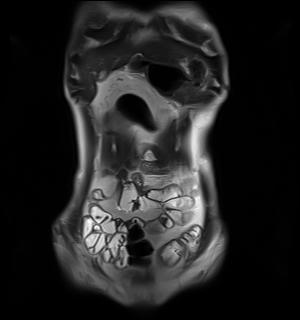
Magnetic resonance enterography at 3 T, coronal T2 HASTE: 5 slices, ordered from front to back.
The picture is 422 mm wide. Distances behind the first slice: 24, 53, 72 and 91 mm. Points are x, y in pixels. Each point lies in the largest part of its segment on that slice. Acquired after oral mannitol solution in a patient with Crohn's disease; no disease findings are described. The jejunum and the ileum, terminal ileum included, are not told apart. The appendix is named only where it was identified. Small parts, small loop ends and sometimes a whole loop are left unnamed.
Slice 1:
Stomach (170, 80), small intestine (jejunum and ileum) (89, 221), transverse colon (134, 108), descending colon (191, 238), sigmoid colon (139, 249).
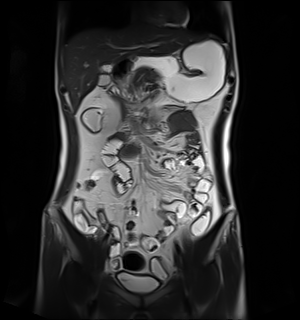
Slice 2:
Stomach (206, 61), duodenum (119, 72), small intestine (jejunum and ileum) (200, 162), transverse colon (91, 118), descending colon (199, 226), sigmoid colon (159, 266).
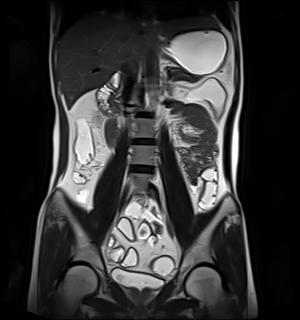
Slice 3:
Stomach (201, 52), duodenum (108, 93), small intestine (jejunum and ileum) (194, 189), cecum (78, 179), ascending colon (84, 149), transverse colon (210, 89), descending colon (207, 198), sigmoid colon (163, 266).
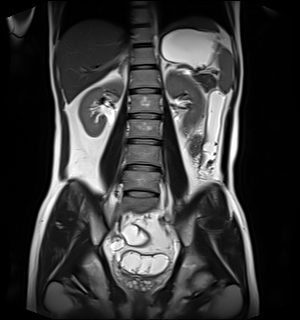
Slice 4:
Stomach (195, 48), small intestine (jejunum and ileum) (195, 162), descending colon (217, 99), sigmoid colon (149, 265).
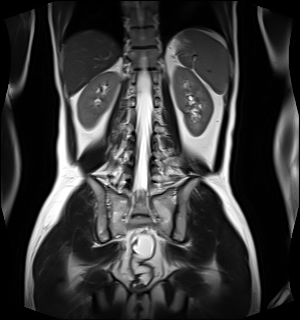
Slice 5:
Stomach (174, 43), rectum (143, 249).
In order along the tract: stomach (slices 1, 2, 3, 4 and 5); duodenum (slices 2 and 3); small intestine (jejunum and ileum) (slices 1, 2, 3 and 4); cecum (slice 3); ascending colon (slice 3); transverse colon (slices 1, 2 and 3); descending colon (slices 1, 2, 3 and 4); sigmoid colon (slices 1, 2, 3 and 4); rectum (slice 5).